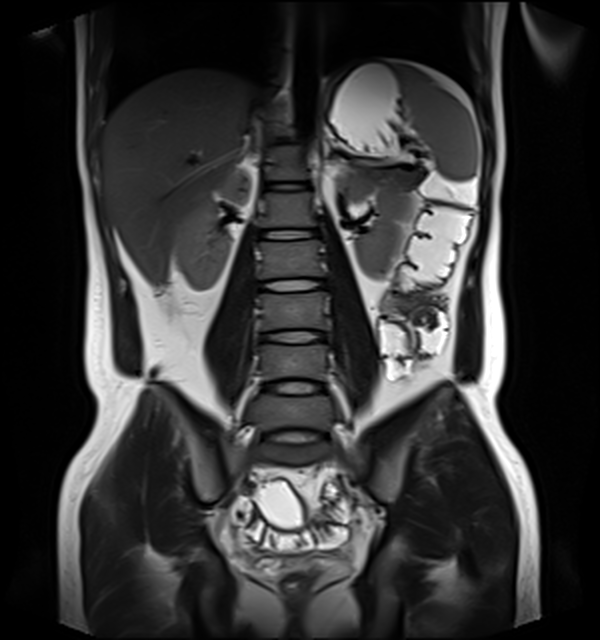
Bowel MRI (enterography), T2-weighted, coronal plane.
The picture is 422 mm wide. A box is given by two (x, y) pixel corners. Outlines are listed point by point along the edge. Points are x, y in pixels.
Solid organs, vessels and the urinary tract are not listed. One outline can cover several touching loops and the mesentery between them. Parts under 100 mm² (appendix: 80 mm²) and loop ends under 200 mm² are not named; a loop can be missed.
Seen on this image: the stomach to the left of the midline, the small intestine on both sides of the midline, the descending colon to the left of the midline, the sigmoid colon and the rectum.
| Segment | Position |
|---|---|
| stomach | box (326, 60)-(403, 157) |
| small intestine | outline (328, 478) (335, 480) (337, 491) (351, 512) (349, 539) (345, 543) (333, 549) (316, 547) (309, 551) (280, 553) (275, 549) (264, 549) (246, 537) (244, 518) (250, 508) (278, 532) (299, 532) (315, 524) (318, 518) (326, 515) (320, 503) (320, 492); outline (434, 292) (445, 294) (447, 343) (437, 355) (428, 357) (418, 351) (416, 326) (404, 309) (404, 300) (421, 300) |
| descending colon | outline (430, 172) (437, 172) (448, 180) (477, 178) (477, 211) (469, 237) (459, 248) (453, 273) (441, 290) (443, 293) (436, 289) (421, 299) (403, 300) (403, 309) (415, 326) (417, 351) (429, 359) (414, 359) (413, 367) (405, 377) (390, 377) (384, 371) (376, 349) (376, 322) (392, 287) (394, 268) (404, 259) (404, 244) (424, 205) (418, 186) |
| sigmoid colon | box (252, 476)-(307, 531) |
| rectum | outline (296, 562) (303, 562) (304, 566) (315, 564) (321, 570) (319, 577) (309, 584) (303, 601) (299, 603) (292, 601) (280, 589) (280, 580) (286, 574) (302, 569) (294, 565) |